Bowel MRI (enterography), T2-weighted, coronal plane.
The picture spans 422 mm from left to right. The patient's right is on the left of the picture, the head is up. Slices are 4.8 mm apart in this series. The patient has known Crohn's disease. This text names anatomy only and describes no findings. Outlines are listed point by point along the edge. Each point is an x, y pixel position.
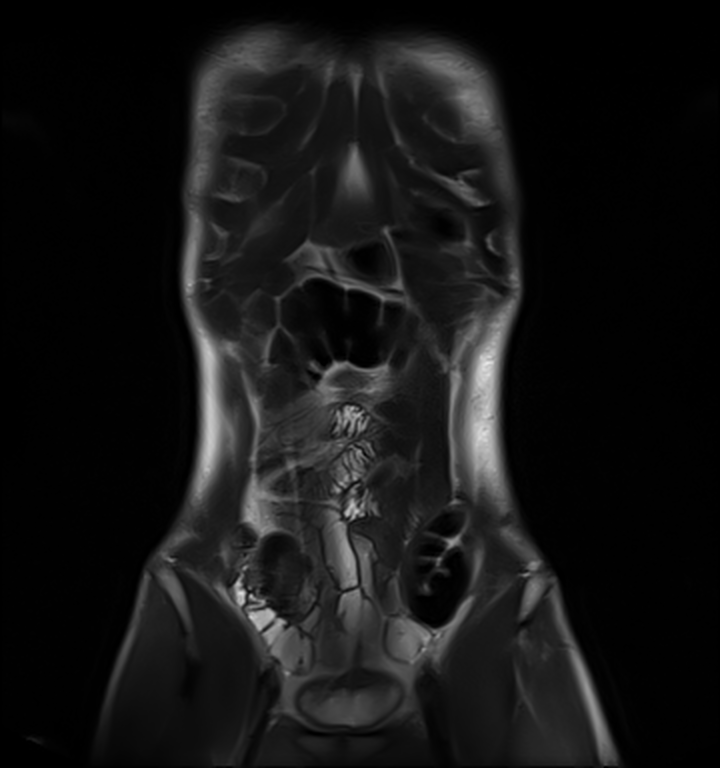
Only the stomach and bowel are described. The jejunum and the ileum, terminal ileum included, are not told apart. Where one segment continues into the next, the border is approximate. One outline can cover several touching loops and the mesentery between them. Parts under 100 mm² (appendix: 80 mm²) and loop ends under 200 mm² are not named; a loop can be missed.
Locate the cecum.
Outline (236, 552) (245, 554) (245, 567) (235, 578) (241, 580) (245, 594) (243, 611) (230, 597) (230, 586) (236, 580) (228, 579) (228, 560).
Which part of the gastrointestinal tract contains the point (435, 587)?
Sigmoid colon.
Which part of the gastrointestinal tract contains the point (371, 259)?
Stomach.
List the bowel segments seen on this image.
Seen on this image: the stomach, the small intestine on both sides of the midline, the appendix on the patient's right, the cecum on the patient's right, the transverse colon on both sides of the midline and the sigmoid colon on the patient's left.